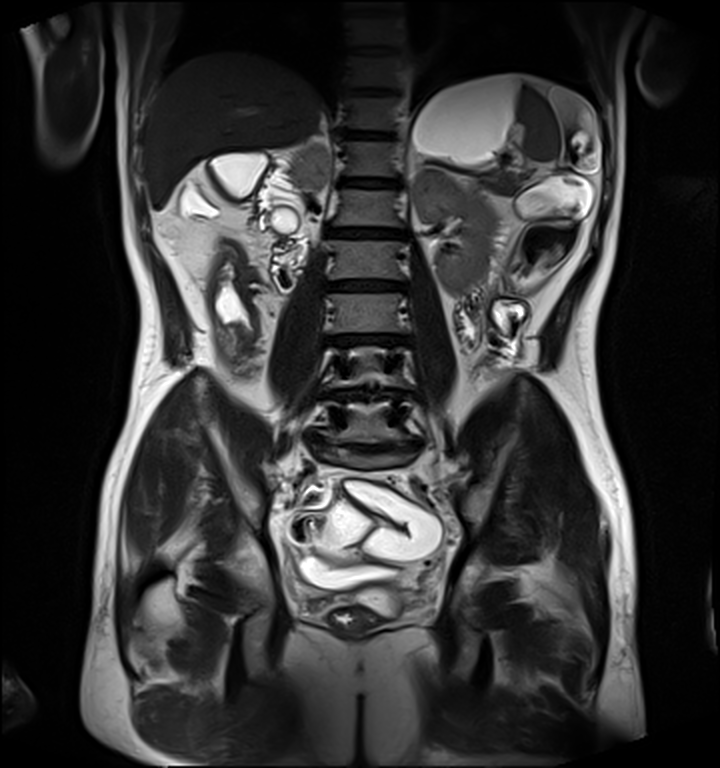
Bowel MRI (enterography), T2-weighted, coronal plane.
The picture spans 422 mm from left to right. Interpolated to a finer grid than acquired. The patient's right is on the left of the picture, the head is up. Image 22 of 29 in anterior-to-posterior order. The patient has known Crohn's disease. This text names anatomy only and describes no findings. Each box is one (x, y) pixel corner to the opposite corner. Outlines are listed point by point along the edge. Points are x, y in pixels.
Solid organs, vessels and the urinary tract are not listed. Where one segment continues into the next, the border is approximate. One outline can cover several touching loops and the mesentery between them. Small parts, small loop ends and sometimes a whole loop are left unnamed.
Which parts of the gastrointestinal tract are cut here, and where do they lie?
Seen on this image: the stomach on the left side, the duodenum on the right side, the jejunum/ileum on both sides, the cecum on the right side, the ascending colon on the right side, the transverse colon on the right side, the descending colon on the left side, the sigmoid colon and the rectum.
The stomach is seen at box (410, 72) to (521, 169).
The duodenum appears in 2 parts: outline 272,156 287,156 291,162 291,179 301,215 289,205 278,205 263,220 269,233 262,233 254,225 254,192; box (270, 232) to (309, 293).
The jejunum/ileum appears in 2 parts: outline 312,482 329,484 333,493 319,514 313,541 309,545 296,545 288,539 288,526 302,505 302,490; outline 496,280 501,280 501,291 492,293 485,302 485,331 481,345 473,353 464,353 454,329 454,306 470,288 489,288.
Cecum: box (212, 328) to (259, 379).
Ascending colon, 2 separate parts: outline 230,148 253,148 271,156 251,199 239,205 218,197 206,177 208,164 204,160; box (204, 238) to (261, 347).
The transverse colon is seen at box (176, 176) to (221, 219).
The descending colon is seen at outline 554,88 567,88 597,110 603,165 597,173 587,176 595,192 593,205 581,222 569,257 539,291 521,298 531,314 521,330 521,357 489,379 474,379 472,368 488,345 486,310 494,296 508,293 504,264 524,227 512,211 512,200 526,186 566,165 562,159 564,122 548,101.
The sigmoid colon occupies outline 346,476 385,482 437,512 445,528 441,545 427,557 397,567 362,561 356,546 374,518 336,487.
The rectum lies in 2 separate regions: outline 336,488 343,492 346,500 355,502 373,518 373,523 357,540 357,555 353,563 343,565 326,561 312,549 320,534 324,533 326,508; box (326, 582) to (401, 637).